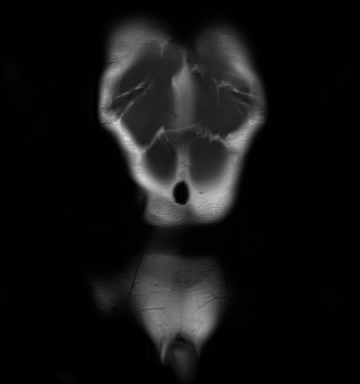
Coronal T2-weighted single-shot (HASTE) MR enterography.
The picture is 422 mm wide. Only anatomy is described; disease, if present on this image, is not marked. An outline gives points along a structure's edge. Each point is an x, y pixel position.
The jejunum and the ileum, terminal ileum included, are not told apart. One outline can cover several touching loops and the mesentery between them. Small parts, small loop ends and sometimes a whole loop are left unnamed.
No stomach, small bowel, colon or rectum is identified on this slice.